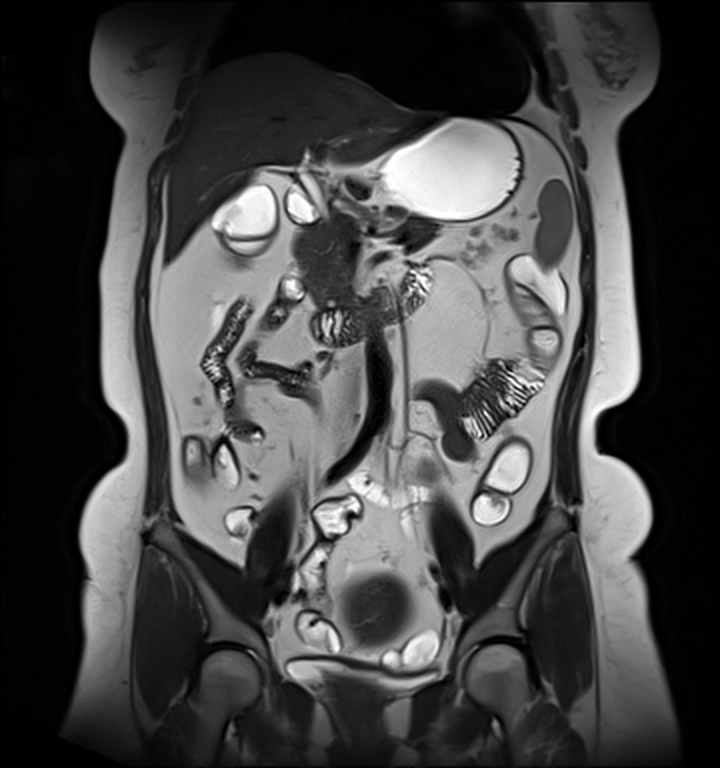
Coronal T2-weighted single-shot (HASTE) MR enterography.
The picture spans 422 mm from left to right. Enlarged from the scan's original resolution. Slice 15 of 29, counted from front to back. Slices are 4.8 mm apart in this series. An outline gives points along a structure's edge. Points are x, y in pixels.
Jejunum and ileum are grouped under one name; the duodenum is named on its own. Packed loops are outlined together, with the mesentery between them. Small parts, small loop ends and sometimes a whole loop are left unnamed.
Seen on this image: the stomach, the duodenum on both sides, the small intestine on both sides, the cecum on the right side, the ascending colon on the right side, the transverse colon on the right side, the descending colon on the left side and the sigmoid colon on both sides.
The stomach lies at outline 450,116 505,122 521,140 527,158 523,183 511,203 487,219 448,223 404,211 384,195 374,175 374,166 390,148 423,134.
The duodenum lies in 2 separate regions: outline 292,182 301,186 303,195 319,212 319,223 296,225 286,217 282,198; outline 410,264 425,264 431,270 431,291 411,319 388,323 349,347 332,347 314,337 310,316 316,310 335,306 348,314 365,312 394,291 392,288 402,281.
The small intestine appears in 6 parts: outline 238,296 245,296 253,302 255,315 247,320 235,351 227,358 227,365 237,390 241,413 265,430 265,443 246,445 241,439 229,436 241,475 235,487 226,487 214,477 210,467 210,444 218,434 226,433 222,429 226,420 212,384 200,369 200,352 218,329 228,304; outline 238,504 249,504 257,514 251,531 243,539 236,539 224,529 224,512; outline 292,264 303,268 309,293 291,310 285,325 263,342 257,359 293,368 318,350 333,352 335,365 321,382 321,413 312,411 297,397 284,395 273,381 244,377 234,367 236,354 258,327 258,320 272,299 280,276; outline 316,540 333,542 333,549 323,564 327,593 333,598 333,603 331,611 323,617 333,622 343,638 343,647 335,655 330,655 319,643 302,643 298,639 294,620 304,609 300,600 306,596 303,591 295,595 288,591 288,580; outline 356,470 365,470 384,488 397,488 402,484 427,484 433,488 429,503 409,510 415,520 415,543 410,543 400,531 398,514 393,509 372,505 348,487 348,478; outline 524,356 551,360 543,387 515,417 500,423 489,439 476,443 469,459 446,461 438,447 438,420 432,408 425,401 410,397 414,384 437,376 454,388 465,388 490,358 519,360.
The cecum lies at outline 190,434 205,436 209,440 209,459 203,469 188,477 182,469 180,444 182,436.
The ascending colon lies at outline 214,232 225,234 230,240 271,238 271,241 261,253 246,255 249,265 238,269 230,261 234,254 220,243.
The transverse colon lies at outline 252,182 269,184 279,204 279,227 271,237 230,239 212,227 210,216 228,196.
The descending colon appears in 2 parts: outline 510,436 527,440 533,448 527,481 513,495 478,483 498,444; outline 522,252 533,252 544,266 555,264 569,286 567,313 558,315 549,310 557,318 563,336 561,355 532,355 526,330 508,303 504,264.
Sigmoid colon, 3 separate parts: outline 346,494 363,500 361,517 349,522 349,531 341,539 320,539 312,523 312,504; outline 422,628 437,628 441,634 441,645 433,663 413,675 394,677 386,673 380,665 380,654 386,648 399,650; outline 478,486 499,492 511,500 511,513 501,523 478,525 470,515 470,502.